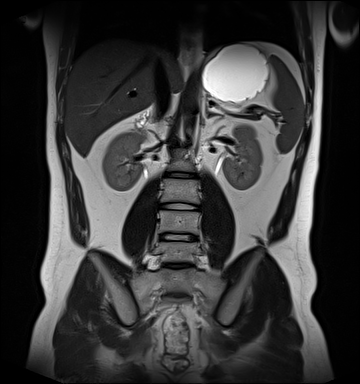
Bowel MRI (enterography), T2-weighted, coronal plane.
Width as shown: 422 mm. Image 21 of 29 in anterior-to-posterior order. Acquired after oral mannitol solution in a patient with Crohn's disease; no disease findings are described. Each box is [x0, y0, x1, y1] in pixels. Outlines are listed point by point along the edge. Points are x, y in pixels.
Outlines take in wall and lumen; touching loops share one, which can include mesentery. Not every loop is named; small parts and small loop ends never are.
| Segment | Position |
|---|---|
| stomach | box [200, 43, 270, 104] |
| duodenum | outline 150,106 152,107 150,121 146,126 140,129 135,129 133,126 135,119 |
| sigmoid colon | box [162, 310, 187, 325] |
| rectum | box [159, 325, 191, 374] |